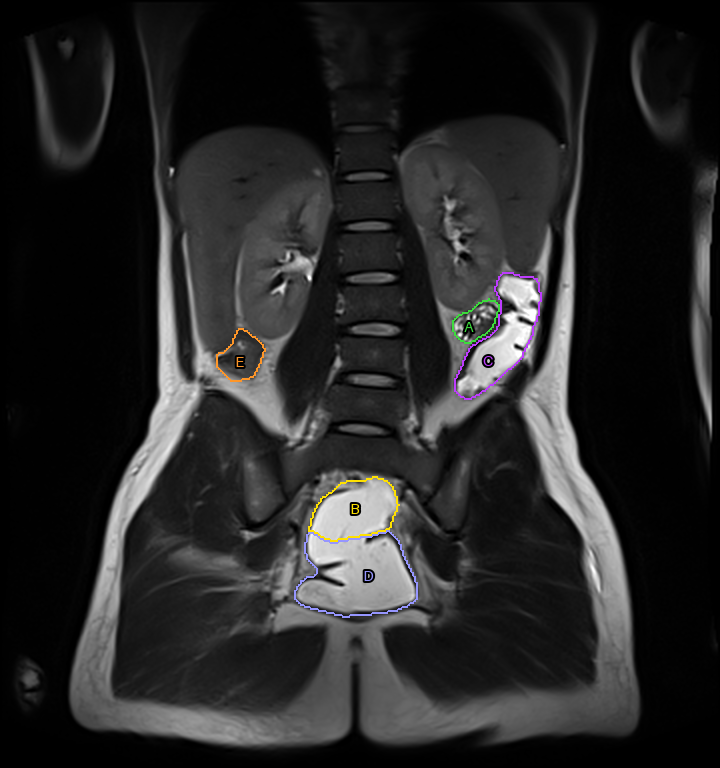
MR enterography, coronal T2-weighted HASTE, with lettered outlines.
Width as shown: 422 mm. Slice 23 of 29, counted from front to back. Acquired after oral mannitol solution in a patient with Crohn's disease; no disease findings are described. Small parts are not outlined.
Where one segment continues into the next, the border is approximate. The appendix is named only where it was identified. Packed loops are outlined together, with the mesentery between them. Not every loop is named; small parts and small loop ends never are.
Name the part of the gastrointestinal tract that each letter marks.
A: jejunum/ileum
B: sigmoid colon
C: descending colon
D: rectum
E: ascending colon